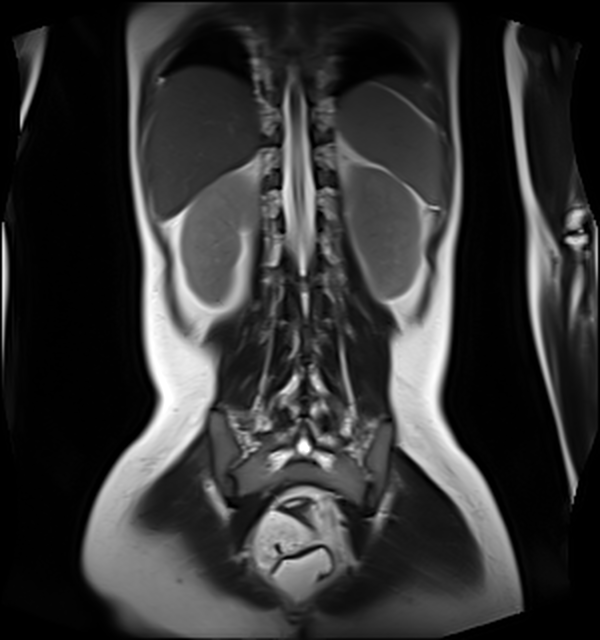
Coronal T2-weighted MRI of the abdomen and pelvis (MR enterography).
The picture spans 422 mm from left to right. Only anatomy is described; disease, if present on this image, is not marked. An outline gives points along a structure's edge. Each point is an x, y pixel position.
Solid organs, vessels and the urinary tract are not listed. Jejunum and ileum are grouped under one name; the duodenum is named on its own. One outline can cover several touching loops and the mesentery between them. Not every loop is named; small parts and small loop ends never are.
This slice shows the small bowel and the rectum.
The small bowel occupies outline (268, 514) (285, 514) (301, 522) (311, 534) (311, 545) (293, 553) (280, 551) (271, 567) (262, 569) (252, 553) (252, 538) (260, 520).
The rectum lies in 2 separate regions: outline (316, 544) (323, 544) (333, 552) (335, 569) (307, 601) (294, 603) (270, 581) (270, 570) (278, 558); outline (288, 498) (313, 498) (319, 508) (319, 529) (314, 529) (309, 521) (297, 513) (282, 513) (274, 509).